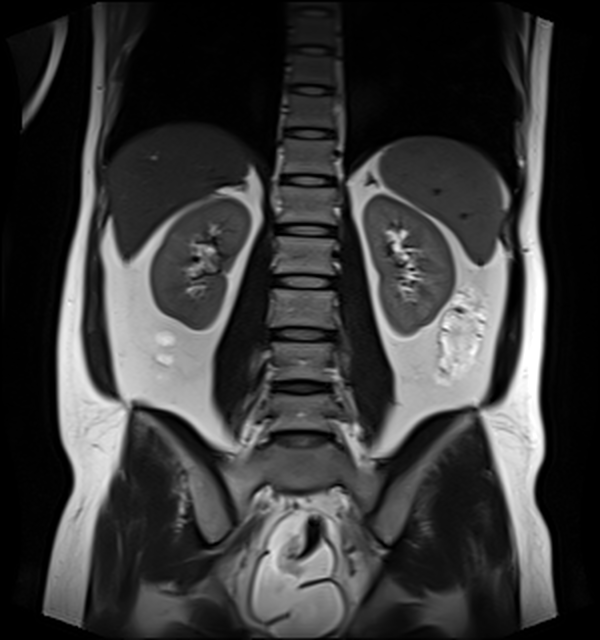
Magnetic resonance enterography at 3 T, coronal T2 HASTE.
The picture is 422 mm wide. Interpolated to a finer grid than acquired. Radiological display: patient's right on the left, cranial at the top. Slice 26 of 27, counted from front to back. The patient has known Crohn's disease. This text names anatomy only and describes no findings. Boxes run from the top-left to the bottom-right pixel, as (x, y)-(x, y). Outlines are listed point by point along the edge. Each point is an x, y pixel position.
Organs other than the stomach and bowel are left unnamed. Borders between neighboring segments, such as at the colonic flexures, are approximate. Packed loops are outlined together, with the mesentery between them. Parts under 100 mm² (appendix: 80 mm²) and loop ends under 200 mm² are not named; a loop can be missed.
Seen on this image: the descending colon on the patient's left and the rectum.
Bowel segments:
- Descending colon: box (436, 284)-(487, 387)
- Rectum: box (246, 508)-(347, 639)